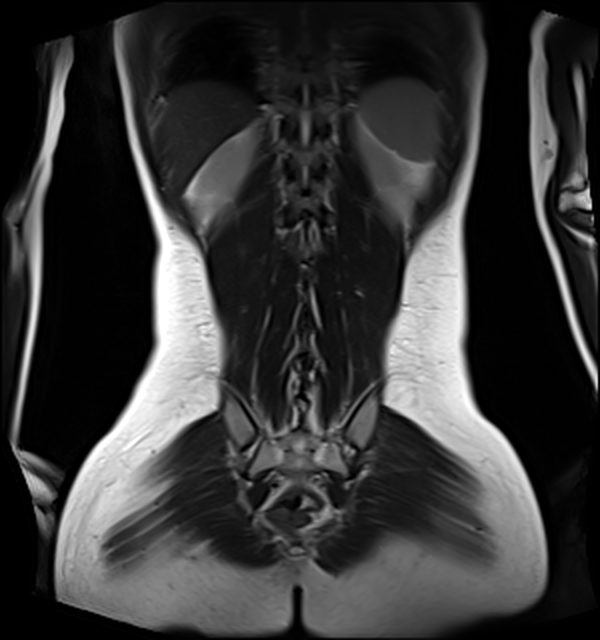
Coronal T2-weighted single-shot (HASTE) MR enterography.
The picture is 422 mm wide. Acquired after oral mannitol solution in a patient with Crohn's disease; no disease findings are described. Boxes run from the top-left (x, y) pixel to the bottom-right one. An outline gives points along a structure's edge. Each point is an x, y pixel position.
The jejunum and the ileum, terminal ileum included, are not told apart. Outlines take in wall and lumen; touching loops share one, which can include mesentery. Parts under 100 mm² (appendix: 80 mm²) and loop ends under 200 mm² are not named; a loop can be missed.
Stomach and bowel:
- Rectum: box (262, 482) to (327, 529)